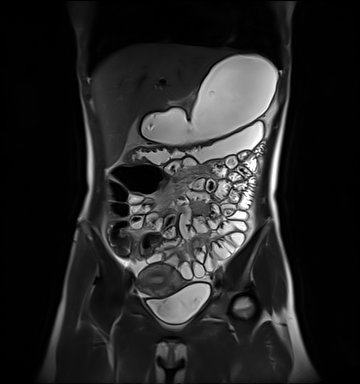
Bowel MRI (enterography), T2-weighted, coronal plane.
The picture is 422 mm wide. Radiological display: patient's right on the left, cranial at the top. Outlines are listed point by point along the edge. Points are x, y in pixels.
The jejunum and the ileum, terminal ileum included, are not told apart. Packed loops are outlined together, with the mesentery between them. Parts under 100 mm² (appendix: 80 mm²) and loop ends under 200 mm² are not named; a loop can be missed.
Seen on this image: the stomach on both sides of the midline, the small intestine on both sides of the midline, the transverse colon on both sides of the midline and the sigmoid colon.
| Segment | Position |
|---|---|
| stomach | outline (246, 52) (259, 53) (269, 58) (279, 71) (276, 92) (271, 104) (262, 116) (227, 135) (189, 146) (163, 145) (148, 141) (139, 134) (139, 121) (150, 111) (179, 106) (188, 113) (199, 85) (212, 64) (227, 55) |
| small intestine | outline (262, 141) (265, 142) (265, 149) (262, 156) (258, 159) (256, 186) (252, 203) (247, 211) (245, 239) (239, 248) (214, 271) (202, 277) (194, 277) (190, 280) (182, 278) (174, 268) (167, 264) (160, 262) (148, 265) (145, 259) (147, 259) (161, 244) (162, 236) (157, 230) (151, 232) (152, 230) (146, 227) (139, 229) (131, 227) (129, 221) (131, 209) (127, 201) (129, 194) (138, 194) (152, 198) (154, 209) (158, 213) (169, 210) (172, 208) (171, 202) (180, 195) (187, 188) (188, 183) (195, 178) (217, 178) (208, 168) (206, 164) (208, 161) (219, 160) (243, 151) (252, 151), minus the area inside outline (197, 201) (203, 202) (208, 206) (208, 212) (206, 214) (195, 214) (193, 212) (191, 203), outline (202, 234) (208, 234) (210, 240) (202, 243) (198, 238) (198, 235) and outline (186, 243) (190, 243) (190, 252) (177, 252) (172, 250) (175, 248) (182, 248); outline (184, 157) (190, 157) (198, 164) (201, 164) (188, 169) (181, 168) (174, 174) (171, 174) (163, 168) (163, 166) (170, 160) (181, 160) |
| transverse colon | outline (257, 119) (264, 122) (265, 133) (262, 140) (252, 150) (242, 150) (222, 158) (208, 160) (205, 163) (198, 163) (190, 156) (184, 156) (181, 159) (170, 159) (162, 167) (147, 163) (135, 165) (122, 163) (126, 153) (137, 146) (165, 146) (169, 150) (177, 147) (182, 151) (187, 151) (195, 145) (208, 145) (215, 139) (227, 136) |
| sigmoid colon | outline (121, 164) (130, 166) (147, 164) (153, 167) (160, 167) (173, 175) (166, 181) (160, 182) (151, 192) (126, 190) (128, 193) (126, 201) (130, 209) (130, 213) (126, 219) (130, 223) (130, 226) (124, 231) (133, 236) (133, 246) (140, 242) (140, 239) (145, 233) (157, 231) (161, 236) (160, 244) (147, 258) (142, 260) (139, 260) (133, 254) (129, 258) (120, 258) (104, 238) (104, 224) (110, 209) (110, 187) (106, 182) (116, 178) (110, 173) (110, 170) |